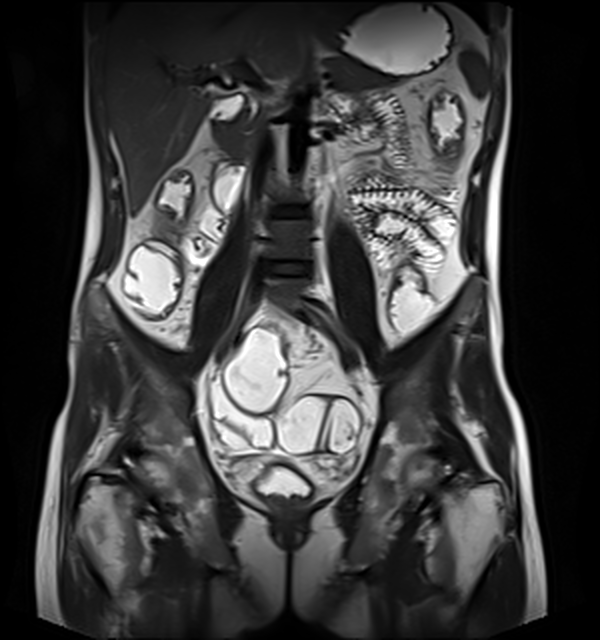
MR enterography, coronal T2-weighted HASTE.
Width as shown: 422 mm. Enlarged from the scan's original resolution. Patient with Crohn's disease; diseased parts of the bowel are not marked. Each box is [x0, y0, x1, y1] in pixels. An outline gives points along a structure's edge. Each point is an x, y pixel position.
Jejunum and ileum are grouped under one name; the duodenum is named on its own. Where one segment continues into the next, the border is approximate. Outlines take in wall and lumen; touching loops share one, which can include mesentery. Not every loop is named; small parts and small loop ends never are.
The slice passes through the stomach on the patient's left, the duodenum on the patient's right, the small intestine on both sides of the midline, the ascending colon on the patient's right, the descending colon on the patient's left, the sigmoid colon on both sides of the midline and the rectum.
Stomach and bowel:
- Stomach: box [338, 2, 455, 77]
- Duodenum: box [208, 92, 247, 123]; box [208, 158, 247, 215]
- Small intestine: outline 208,206 229,216 229,227 215,257 203,269 194,271 182,259 178,248 186,238 198,233 198,220; outline 216,382 225,401 234,410 252,420 269,418 275,424 273,447 230,447 220,439 214,427 212,409 212,384; outline 338,90 352,94 395,94 405,110 407,135 411,142 413,169 409,172 409,181 428,190 455,190 453,209 457,229 445,246 445,257 435,271 424,271 413,257 403,253 393,260 391,267 380,269 346,213 348,176 379,170 382,158 363,145 346,139 340,124 328,119 322,111 322,100
- Ascending colon: outline 176,166 189,168 195,190 191,213 179,228 177,242 177,251 185,268 185,283 169,317 165,321 156,321 142,317 128,303 120,289 120,278 130,248 154,233 160,221 154,198 160,184
- Descending colon: box [388, 256, 437, 331]; box [426, 96, 465, 173]
- Sigmoid colon: outline 262,322 285,328 285,341 289,346 287,373 291,378 286,404 306,394 329,394 345,396 359,408 363,421 351,451 343,455 288,455 274,447 276,424 269,417 248,417 226,399 222,391 222,372 232,356 242,351 240,344 246,332
- Rectum: box [252, 462, 315, 511]